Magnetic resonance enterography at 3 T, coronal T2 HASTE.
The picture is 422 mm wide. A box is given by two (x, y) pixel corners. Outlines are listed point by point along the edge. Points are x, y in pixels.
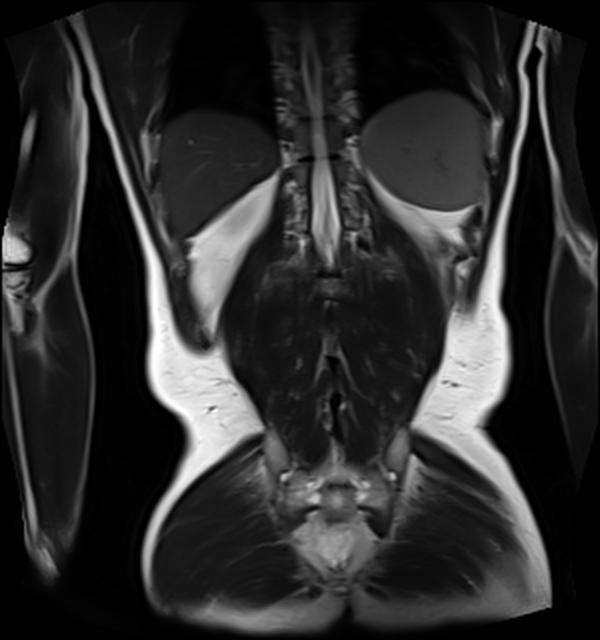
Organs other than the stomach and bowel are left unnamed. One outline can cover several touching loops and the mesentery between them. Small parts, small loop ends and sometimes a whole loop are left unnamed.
Seen on this image: the rectum.
Stomach and bowel:
- Rectum: box (318, 526)-(353, 571)